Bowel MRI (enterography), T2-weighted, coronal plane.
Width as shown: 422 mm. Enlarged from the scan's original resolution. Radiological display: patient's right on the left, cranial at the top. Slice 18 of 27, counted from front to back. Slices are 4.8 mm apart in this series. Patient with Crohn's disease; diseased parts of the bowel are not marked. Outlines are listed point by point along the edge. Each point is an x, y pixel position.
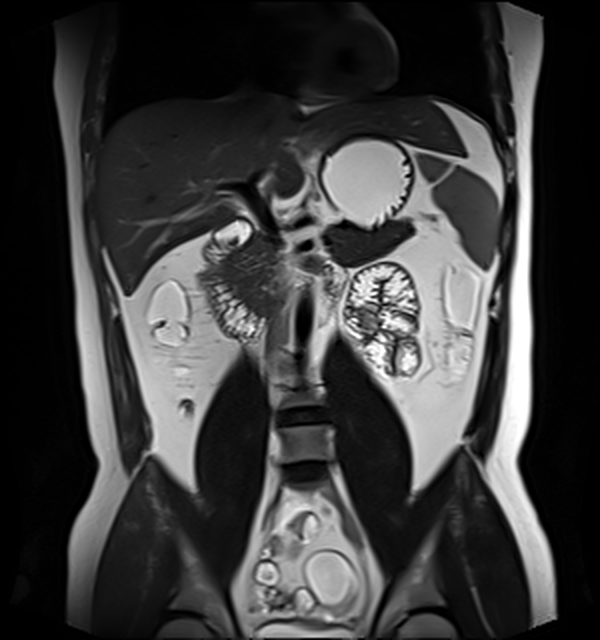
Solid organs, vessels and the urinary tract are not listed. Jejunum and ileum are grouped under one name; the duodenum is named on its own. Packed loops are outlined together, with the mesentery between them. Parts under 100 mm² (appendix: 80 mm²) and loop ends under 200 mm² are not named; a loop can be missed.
The slice passes through the stomach, the duodenum, the small bowel on both sides, the appendix on the right side, the ascending colon on the right side, the descending colon on the left side and the sigmoid colon.
Gastrointestinal tract on this slice:
- Stomach: outline 360,134 395,140 409,154 415,174 405,205 391,219 371,231 352,225 330,207 316,175 320,158 328,148
- Duodenum: outline 236,216 247,216 255,226 255,233 221,264 219,273 252,310 267,318 259,341 245,345 226,337 218,329 206,296 196,283 202,267 202,260 198,257 200,246 210,239 218,226; outline 274,262 292,278 309,274 311,279 303,287 292,287 289,291 262,291 258,287 262,268; outline 326,258 333,260 345,274 345,283 339,293 332,293 330,284 320,277 322,262
- Small bowel: outline 286,500 301,502 315,512 319,518 319,531 309,543 301,544 303,551 295,561 288,559 285,553 273,556 281,572 279,587 293,590 305,586 313,594 315,603 331,616 327,623 270,617 262,613 254,593 252,568 258,559 260,546 270,537 266,516, excluding the area inside outline 282,532 291,532 297,538 297,541 294,541 293,543 290,541 286,547 280,539 280,534; outline 378,262 395,262 403,266 409,272 419,298 419,327 415,339 421,348 421,365 411,377 378,375 342,323 342,302 350,280 358,270
- Appendix: outline 182,398 191,398 195,404 195,411 191,417 184,415 178,409 178,402
- Ascending colon: outline 168,278 177,280 185,288 191,304 187,322 189,335 179,347 158,347 146,321 152,290
- Descending colon: outline 450,260 467,264 481,278 473,359 459,381 452,381 446,371 446,342 450,330 442,309 442,270
- Sigmoid colon: outline 322,548 345,554 357,572 355,597 349,609 341,615 320,607 304,581 306,558